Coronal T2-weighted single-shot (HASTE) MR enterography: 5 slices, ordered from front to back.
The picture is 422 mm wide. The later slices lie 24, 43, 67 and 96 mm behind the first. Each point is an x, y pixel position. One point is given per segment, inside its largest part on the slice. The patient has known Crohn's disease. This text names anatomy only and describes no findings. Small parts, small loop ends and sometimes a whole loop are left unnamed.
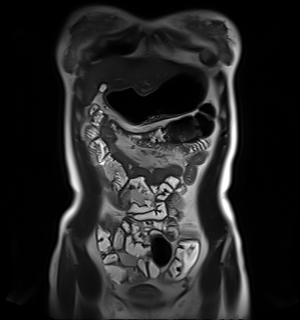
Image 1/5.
Stomach (183, 93), small intestine (173, 181), cecum (107, 226), transverse colon (189, 128), descending colon (189, 246), sigmoid colon (162, 251).
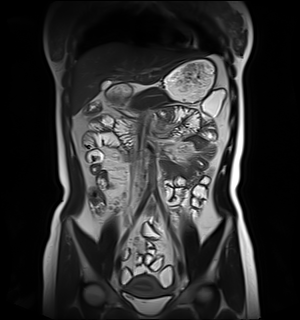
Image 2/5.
Stomach (191, 81), duodenum (119, 94), small intestine (181, 112), cecum (98, 210), ascending colon (96, 197), transverse colon (212, 105), descending colon (199, 198), sigmoid colon (166, 277).
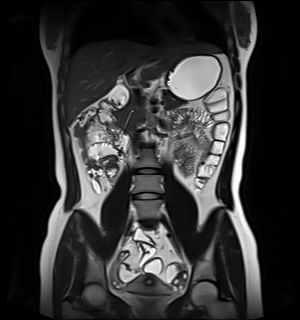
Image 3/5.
Stomach (193, 77), duodenum (118, 97), small intestine (203, 120), ascending colon (94, 175), transverse colon (217, 95), descending colon (220, 113), sigmoid colon (155, 266).
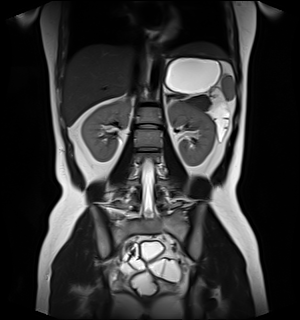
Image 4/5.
Stomach (187, 75), small intestine (133, 261), descending colon (219, 113), sigmoid colon (168, 269), rectum (144, 284).
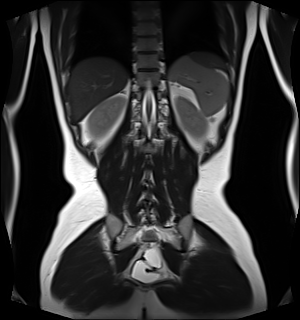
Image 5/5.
Rectum (144, 270).
In order along the tract: stomach on images 1, 2, 3 and 4; duodenum on images 2 and 3; small intestine on images 1, 2, 3 and 4; cecum on images 1 and 2; ascending colon on images 2 and 3; transverse colon on images 1, 2 and 3; descending colon on images 1, 2, 3 and 4; sigmoid colon on images 1, 2, 3 and 4; rectum on images 4 and 5.